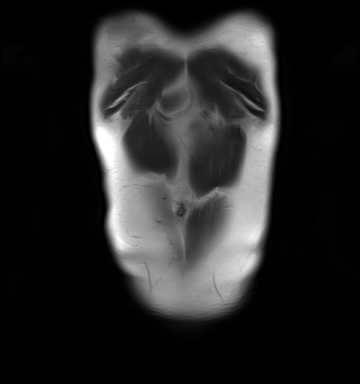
MR enterography, coronal T2-weighted HASTE.
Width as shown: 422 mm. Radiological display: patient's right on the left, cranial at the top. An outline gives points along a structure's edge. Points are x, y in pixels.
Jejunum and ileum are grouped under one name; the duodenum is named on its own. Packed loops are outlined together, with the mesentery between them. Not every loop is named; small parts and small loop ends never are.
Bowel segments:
- Stomach: outline 166,97 173,98 176,102 175,105 169,110 165,110 162,106 162,100